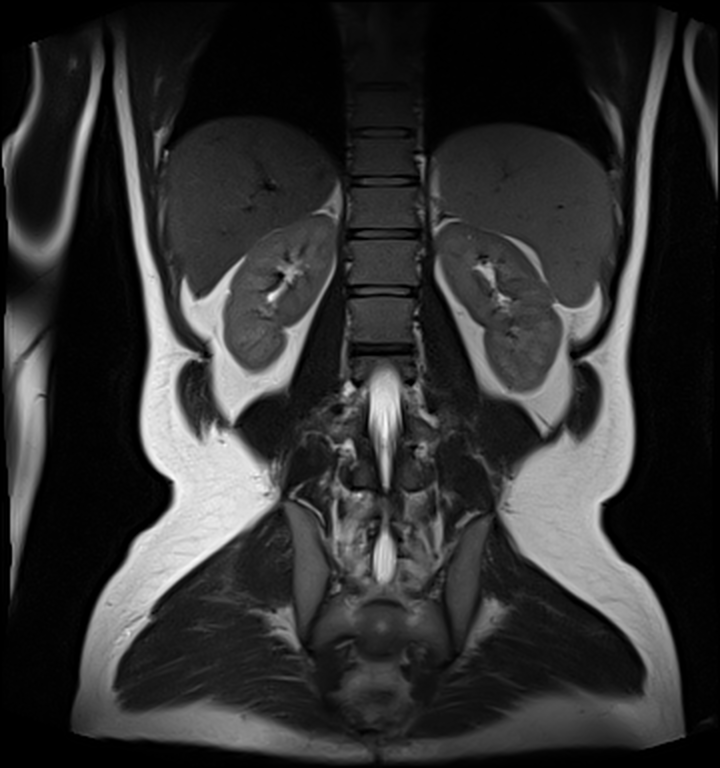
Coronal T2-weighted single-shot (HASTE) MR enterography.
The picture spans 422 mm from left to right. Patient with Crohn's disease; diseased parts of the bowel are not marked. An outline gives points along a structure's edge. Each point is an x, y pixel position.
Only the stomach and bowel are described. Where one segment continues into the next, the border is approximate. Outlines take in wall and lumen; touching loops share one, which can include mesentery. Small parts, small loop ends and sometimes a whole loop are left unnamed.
This image shows no part of the stomach, small intestine, colon or rectum.